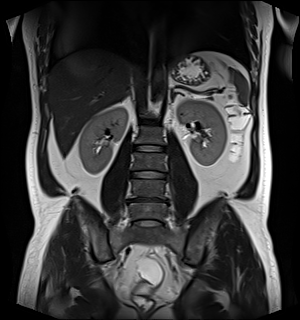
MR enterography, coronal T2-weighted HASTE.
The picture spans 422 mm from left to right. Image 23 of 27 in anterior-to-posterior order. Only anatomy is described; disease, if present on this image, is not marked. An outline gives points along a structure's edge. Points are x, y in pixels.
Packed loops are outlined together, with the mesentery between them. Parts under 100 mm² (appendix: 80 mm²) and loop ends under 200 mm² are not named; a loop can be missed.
The stomach occupies outline 188,55 200,57 209,69 209,78 198,85 189,85 178,82 174,80 170,74 170,70 177,62.
The descending colon occupies outline 229,100 236,100 241,105 246,106 251,114 251,117 243,131 241,153 238,160 235,162 232,162 229,159 229,138 231,130 227,119 227,113 224,109.
The rectum lies at outline 141,254 151,254 154,256 160,262 165,273 161,285 153,289 149,294 149,297 155,301 155,305 147,313 143,313 136,306 131,300 132,298 130,295 135,285 141,280 135,264 135,260.